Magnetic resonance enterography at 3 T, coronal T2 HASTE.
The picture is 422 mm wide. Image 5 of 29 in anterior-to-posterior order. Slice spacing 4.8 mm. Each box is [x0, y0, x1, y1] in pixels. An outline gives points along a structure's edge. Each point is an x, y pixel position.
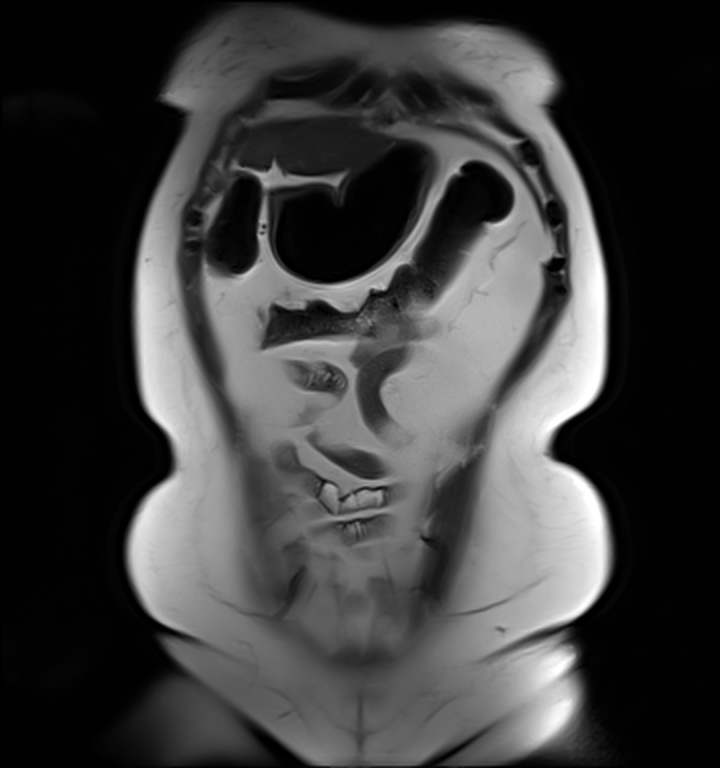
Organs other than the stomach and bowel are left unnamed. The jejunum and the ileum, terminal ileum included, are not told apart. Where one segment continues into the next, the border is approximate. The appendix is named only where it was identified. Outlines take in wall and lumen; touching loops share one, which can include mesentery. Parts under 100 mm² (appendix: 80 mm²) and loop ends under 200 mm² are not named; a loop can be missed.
This slice shows the stomach on both sides, the small intestine on both sides and the transverse colon on both sides.
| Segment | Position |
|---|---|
| stomach | box [264, 136, 439, 285] |
| small intestine | outline 286,440 293,442 299,461 313,468 322,478 331,480 342,496 350,488 394,484 403,484 405,491 398,489 399,499 383,507 306,517 302,511 304,504 316,500 299,485 282,477 272,463 272,450; outline 280,360 301,360 310,366 318,360 325,360 339,366 347,378 345,397 307,425 288,425 304,406 321,408 336,398 331,393 300,391 290,385 280,367; box [282, 536, 319, 559]; outline 316,426 322,442 373,452 393,468 393,473 381,481 368,481 338,469 306,445 304,436; box [308, 512, 395, 545]; outline 402,312 437,318 441,333 412,343 409,361 381,384 383,407 413,436 407,447 392,449 368,433 356,403 356,370 346,358 358,343 360,332 379,328; box [368, 576, 399, 615] |
| transverse colon | box [204, 172, 263, 277]; outline 460,160 479,160 501,168 511,180 513,203 503,221 487,224 487,235 482,235 471,248 459,275 435,303 402,311 367,331 348,331 341,337 310,337 271,347 260,345 272,300 289,310 301,308 317,296 347,312 360,303 368,288 383,286 398,264 409,264 412,248 428,227 444,182 |